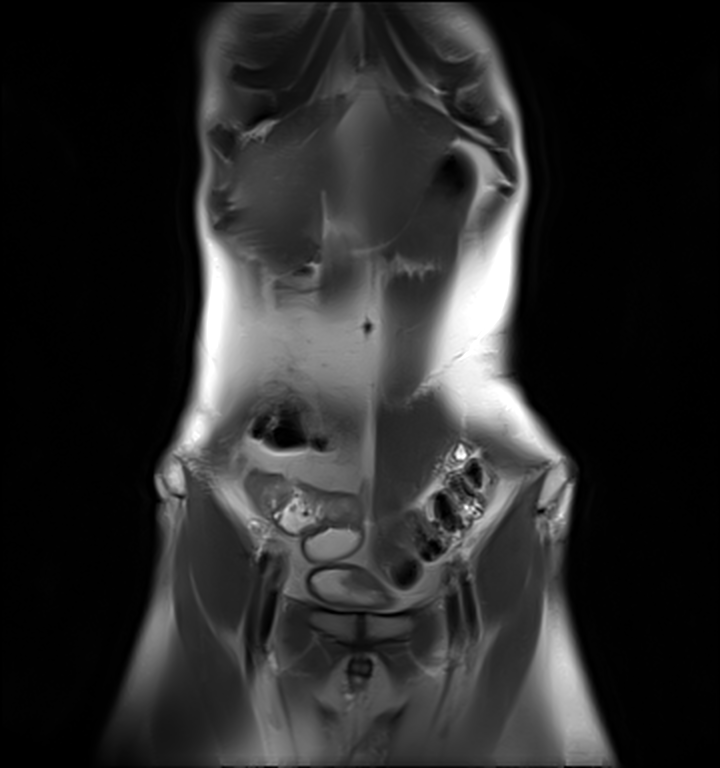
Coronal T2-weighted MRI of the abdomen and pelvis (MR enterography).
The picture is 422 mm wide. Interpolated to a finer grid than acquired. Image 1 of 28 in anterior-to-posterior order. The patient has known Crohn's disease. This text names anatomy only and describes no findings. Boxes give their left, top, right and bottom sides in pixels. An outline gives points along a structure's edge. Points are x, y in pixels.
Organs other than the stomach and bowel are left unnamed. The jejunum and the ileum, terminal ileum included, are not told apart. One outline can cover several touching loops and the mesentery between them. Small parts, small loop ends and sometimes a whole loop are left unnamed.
Stomach: box left=432, top=150, right=473, bottom=201.
The small intestine (jejunum and ileum) appears in 2 parts: box left=244, top=470, right=363, bottom=565; outline (456, 440) (473, 444) (475, 449) (467, 463) (444, 481) (436, 466).
Transverse colon, 2 separate parts: box left=248, top=396, right=307, bottom=455; box left=308, top=434, right=331, bottom=451.
The descending colon is seen at outline (476, 458) (495, 476) (495, 489) (489, 505) (441, 555) (433, 561) (420, 559) (412, 536) (394, 524) (412, 510) (423, 512) (430, 501) (430, 492) (443, 488) (452, 476).
Sigmoid colon: box left=370, top=526, right=425, bottom=589.